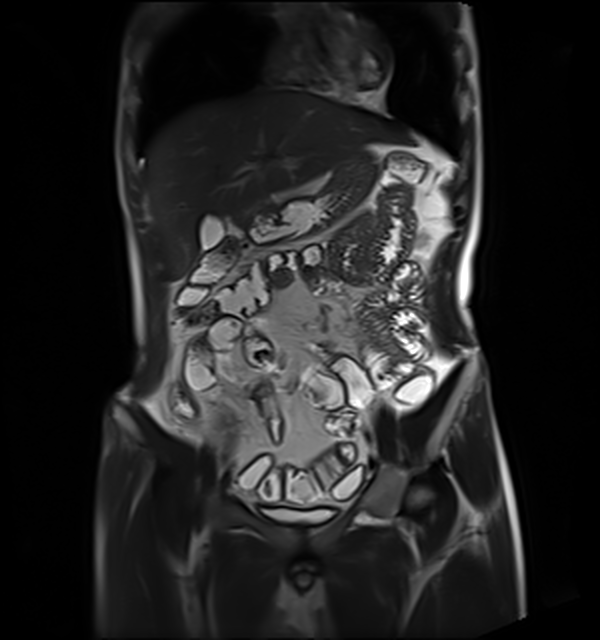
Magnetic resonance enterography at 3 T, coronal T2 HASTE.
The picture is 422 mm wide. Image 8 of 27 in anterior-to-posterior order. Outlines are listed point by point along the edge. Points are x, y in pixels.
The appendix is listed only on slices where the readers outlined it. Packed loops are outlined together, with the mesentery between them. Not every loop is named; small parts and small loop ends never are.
Seen on this image: the stomach on both sides, the small intestine on both sides, the transverse colon on both sides, the descending colon on the left side and the sigmoid colon on the left side.
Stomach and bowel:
- Stomach: outline 350,162 373,164 379,170 369,195 359,205 340,215 325,229 299,239 254,245 246,237 244,226 256,212 266,206 279,206 292,196 317,194 338,168
- Small intestine: outline 258,314 265,320 261,331 275,348 277,369 270,373 248,365 240,346 236,345 217,385 191,394 199,406 199,415 189,421 180,421 168,407 168,394 180,379 182,356 190,338 201,334 220,316 247,320; outline 404,184 413,188 417,235 409,257 421,266 425,276 423,315 431,357 395,387 380,391 359,412 361,425 351,436 357,446 357,459 317,503 264,503 253,491 246,491 236,483 238,472 254,456 269,452 278,466 293,464 303,468 336,441 324,429 328,412 308,401 298,380 308,366 320,365 318,352 322,348 358,359 358,348 366,334 354,315 352,302 368,291 363,287 350,287 343,295 328,293 314,297 301,279 296,279 285,289 272,289 270,280 278,270 297,272 300,268 317,266 324,259 326,240 338,228 358,214 375,212 380,190; outline 260,382 271,382 273,395 269,405 277,408 285,420 285,433 279,445 270,441 266,418 250,397 252,390
- Transverse colon: outline 226,236 235,236 239,240 239,259 211,288 204,304 222,286 235,282 250,262 265,258 276,250 301,250 314,242 325,244 325,249 321,261 315,265 302,265 295,271 278,269 269,280 271,301 257,313 249,317 220,315 209,325 190,327 176,315 174,296 196,267 200,256; outline 392,150 411,152 427,162 429,169 421,183 404,183 387,189 380,187 382,162
- Descending colon: outline 422,366 429,366 435,372 431,393 417,405 392,405 390,402 396,386
- Sigmoid colon: outline 356,464 365,466 365,481 359,491 343,503 332,499 330,486